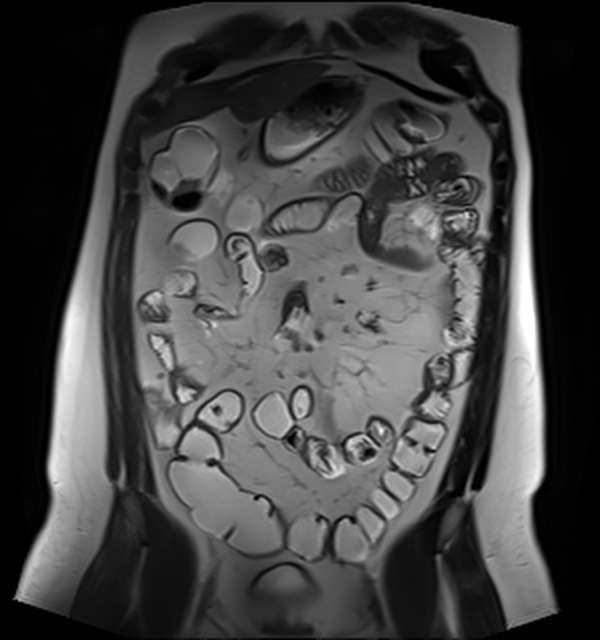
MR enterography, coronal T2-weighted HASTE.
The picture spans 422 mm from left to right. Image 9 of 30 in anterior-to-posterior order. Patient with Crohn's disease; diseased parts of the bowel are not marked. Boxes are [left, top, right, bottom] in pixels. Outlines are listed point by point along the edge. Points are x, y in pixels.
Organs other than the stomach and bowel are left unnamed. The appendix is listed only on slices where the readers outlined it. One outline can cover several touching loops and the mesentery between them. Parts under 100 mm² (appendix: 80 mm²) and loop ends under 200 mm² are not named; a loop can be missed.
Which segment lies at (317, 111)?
Stomach.
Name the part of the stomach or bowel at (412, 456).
Descending colon.
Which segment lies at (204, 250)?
Small intestine (jejunum and ileum).
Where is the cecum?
Box [146, 390, 183, 449].
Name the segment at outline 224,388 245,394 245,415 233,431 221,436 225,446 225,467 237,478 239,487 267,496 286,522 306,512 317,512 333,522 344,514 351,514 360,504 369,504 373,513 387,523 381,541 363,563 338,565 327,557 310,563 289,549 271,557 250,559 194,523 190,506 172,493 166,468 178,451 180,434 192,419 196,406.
Sigmoid colon.
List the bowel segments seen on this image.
This slice shows the stomach, the small intestine (jejunum and ileum) on both sides, the cecum on the right side, the transverse colon on both sides, the descending colon on the left side and the sigmoid colon on both sides.